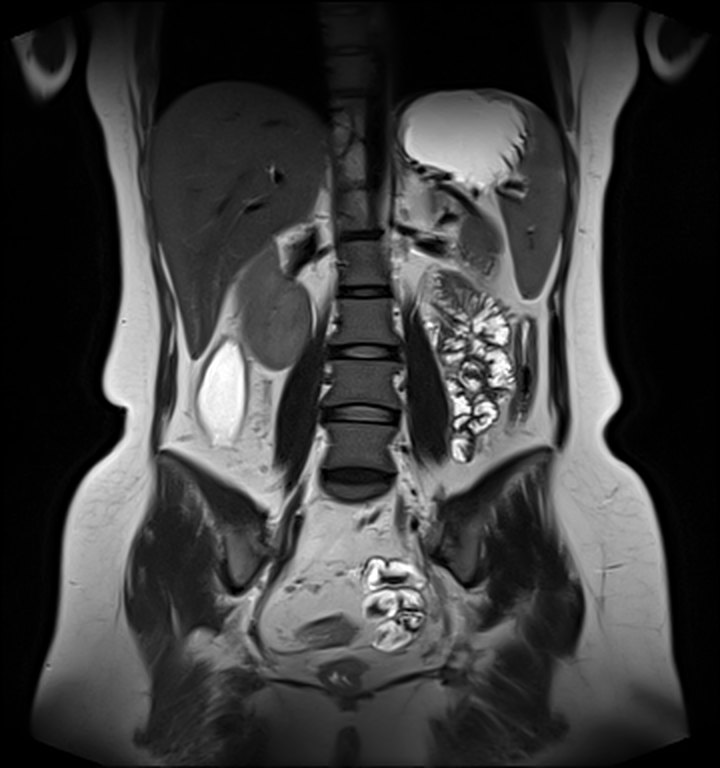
MR enterography, coronal T2-weighted HASTE.
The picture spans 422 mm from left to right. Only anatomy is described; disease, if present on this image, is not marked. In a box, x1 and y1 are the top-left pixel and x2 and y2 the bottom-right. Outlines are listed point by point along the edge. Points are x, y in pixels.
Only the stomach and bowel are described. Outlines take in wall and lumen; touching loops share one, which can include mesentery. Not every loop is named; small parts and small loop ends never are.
The slice passes through the stomach on the patient's left, the small intestine (jejunum and ileum), the ascending colon on the patient's right, the transverse colon on the patient's right, the descending colon on the patient's left, the sigmoid colon and the rectum.
The stomach occupies box x1=392 y1=86 x2=533 y2=193.
The small intestine (jejunum and ileum) lies in 2 separate regions: box x1=360 y1=556 x2=429 y2=653; outline 462,248 475,250 493,262 495,273 481,291 501,300 509,310 513,341 505,353 515,374 513,395 497,404 499,417 475,438 469,463 456,463 448,451 452,406 442,387 444,368 436,357 428,326 416,311 416,306 430,295 432,274 440,268 465,274 476,283 478,274 470,273 456,259.
The ascending colon occupies box x1=194 y1=358 x2=249 y2=445.
The transverse colon lies at box x1=206 y1=334 x2=245 y2=359.
The descending colon is seen at outline 522,314 537,322 535,395 525,425 517,433 506,435 504,426 510,417 510,404 518,393 518,378 514,373 514,330.
The sigmoid colon is seen at box x1=296 y1=616 x2=357 y2=649.
The rectum lies at box x1=318 y1=656 x2=367 y2=691.